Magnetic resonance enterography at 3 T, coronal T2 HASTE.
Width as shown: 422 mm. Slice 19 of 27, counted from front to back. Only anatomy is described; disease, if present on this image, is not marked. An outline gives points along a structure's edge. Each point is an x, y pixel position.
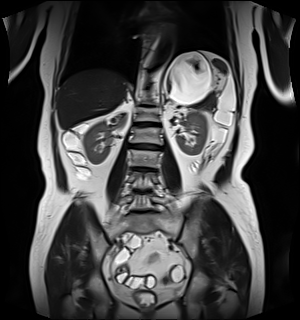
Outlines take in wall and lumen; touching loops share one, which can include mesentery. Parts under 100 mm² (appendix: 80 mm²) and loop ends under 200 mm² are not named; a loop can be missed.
This slice shows the stomach to the left of the midline, the jejunum/ileum on both sides of the midline, the ascending colon to the right of the midline, the descending colon to the left of the midline, the sigmoid colon on both sides of the midline and the rectum.
{"stomach": "outline 189,51 198,51 205,56 212,69 212,80 210,90 202,100 189,105 184,105 167,99 162,86 162,79 169,62 175,56", "jejunum/ileum": "outline 133,234 141,238 142,245 137,248 125,262 117,264 115,263 114,256 120,247; outline 194,161 197,161 199,163 199,167 196,172 193,172 189,169 190,164", "ascending colon": "outline 82,123 87,123 89,125 87,130 81,137 81,152 86,160 86,166 91,171 91,175 85,180 79,179 76,176 75,167 67,155 61,141 61,135 63,132", "descending colon": "outline 229,73 232,74 235,97 232,123 228,127 226,141 217,155 214,156 207,163 205,168 199,172 203,164 201,158 205,148 209,144 211,128 215,124 212,114 217,106 217,97 224,87", "sigmoid colon": "outline 122,263 126,263 130,267 130,272 135,275 152,274 156,278 156,284 151,288 127,288 121,283 118,283 115,280 115,267; outline 153,252 157,252 160,255 160,258 148,264 149,255; outline 175,264 179,264 184,267 185,278 180,282 169,282 164,284 162,282 163,277 168,275 169,269", "rectum": "outline 138,290 150,290 154,292 156,295 156,302 147,307 140,306 133,298 133,293"}